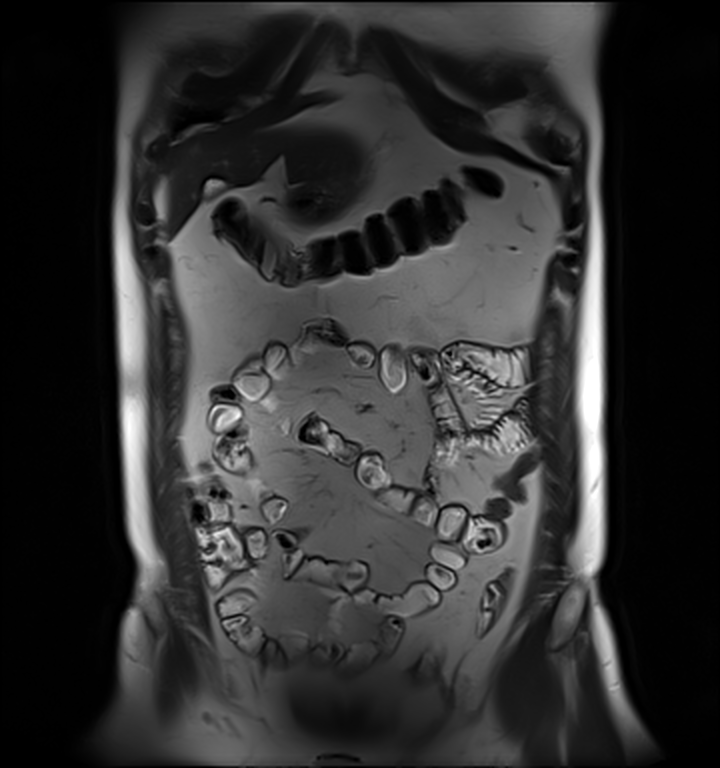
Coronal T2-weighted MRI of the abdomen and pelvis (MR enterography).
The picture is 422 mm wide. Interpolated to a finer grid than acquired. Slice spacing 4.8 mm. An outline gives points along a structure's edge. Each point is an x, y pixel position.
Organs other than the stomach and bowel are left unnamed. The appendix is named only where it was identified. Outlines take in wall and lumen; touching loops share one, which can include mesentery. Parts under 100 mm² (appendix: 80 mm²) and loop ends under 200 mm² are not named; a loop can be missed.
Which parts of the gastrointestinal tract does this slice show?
The slice passes through the stomach, the small intestine (jejunum and ileum) on both sides, the cecum on the right side, the ascending colon on the right side, the transverse colon on both sides, the descending colon on the left side and the sigmoid colon on the left side.
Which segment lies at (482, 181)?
Transverse colon.
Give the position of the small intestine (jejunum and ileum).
Outline 326,318 335,320 350,340 367,340 376,348 386,344 441,348 452,340 475,340 492,346 531,344 537,356 533,383 508,389 497,400 502,408 509,408 518,396 529,394 529,419 539,452 537,467 523,478 527,501 514,503 507,518 505,543 493,553 470,555 467,565 457,574 457,585 443,594 441,603 405,622 405,635 395,653 365,669 314,665 307,659 285,667 264,665 242,653 226,637 214,609 214,602 235,588 240,583 238,576 252,565 234,526 272,529 258,509 256,480 289,502 289,511 277,527 301,530 301,549 306,554 340,562 367,562 371,568 369,587 378,592 401,592 422,577 430,559 428,548 434,541 434,532 429,527 380,507 356,481 351,467 314,451 296,437 300,420 315,412 362,448 377,450 398,484 419,488 432,455 434,418 415,377 409,378 401,393 392,395 380,383 375,367 358,367 343,347 322,345 273,384 275,411 266,411 259,403 241,404 243,423 249,432 247,443 255,458 253,473 249,477 232,475 212,459 214,436 206,425 208,392 218,384 227,384 240,362 259,352 270,340 289,346 306,324, not counting the area inside outline 454,390 465,392 479,406 475,417 471,421 464,417 456,401, outline 468,452 515,456 511,467 493,480 497,495 490,497 479,513 459,501 442,503 438,499 442,472 453,468, outline 272,546 281,554 281,577 286,582 311,584 325,598 329,635 310,637 300,631 278,639 254,623 252,612 264,591 260,564 and outline 348,604 375,610 379,621 369,635 346,643 338,634 342,629 342,610.
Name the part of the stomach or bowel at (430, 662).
Sigmoid colon.
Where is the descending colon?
Outline 504,568 513,568 513,585 507,603 493,627 483,637 476,637 474,624 484,586.